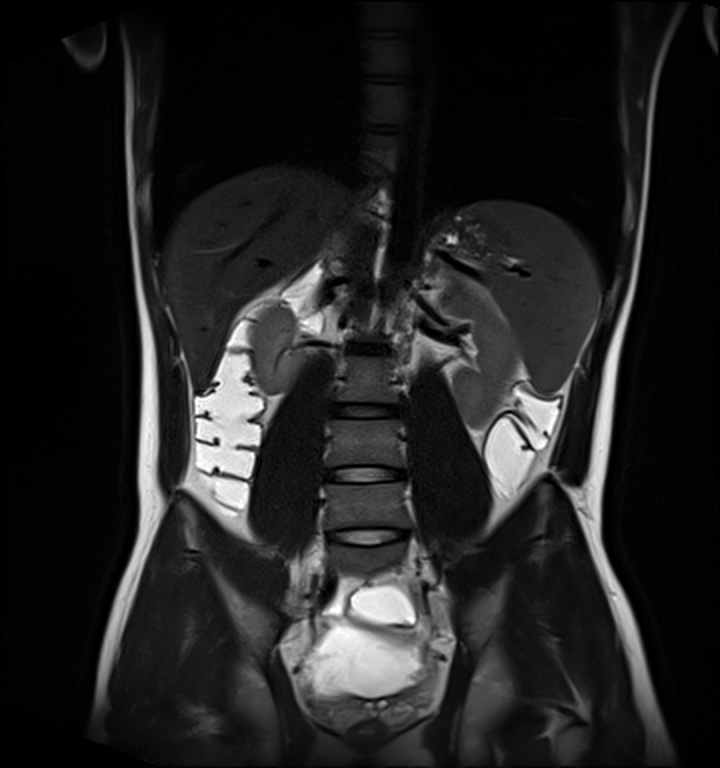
Magnetic resonance enterography at 3 T, coronal T2 HASTE.
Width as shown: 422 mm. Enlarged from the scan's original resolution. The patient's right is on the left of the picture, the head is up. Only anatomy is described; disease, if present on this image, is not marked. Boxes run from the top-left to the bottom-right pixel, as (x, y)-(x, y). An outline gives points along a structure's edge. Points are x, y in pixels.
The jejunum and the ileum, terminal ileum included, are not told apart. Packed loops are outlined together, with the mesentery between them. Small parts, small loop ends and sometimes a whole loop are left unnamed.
{"duodenum": "outline (318, 258) (325, 258) (327, 269) (313, 292) (311, 303) (316, 312) (323, 314) (325, 325) (319, 335) (310, 335) (300, 329) (296, 316) (280, 301) (278, 294) (296, 274)", "ascending colon": "box (192, 308)-(267, 517)", "descending colon": "outline (518, 380) (529, 382) (540, 396) (563, 396) (563, 405) (551, 441) (535, 456) (517, 499) (511, 505) (502, 505) (488, 491) (482, 438) (490, 422) (510, 407) (510, 388)", "sigmoid colon": "box (344, 582)-(419, 641)", "rectum": "box (348, 718)-(387, 749)"}